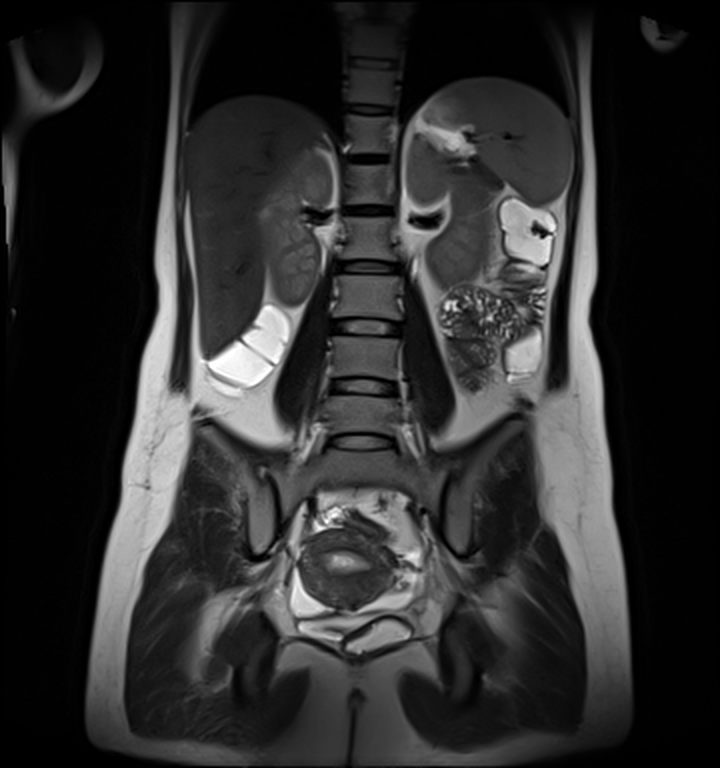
Coronal T2-weighted MRI of the abdomen and pelvis (MR enterography).
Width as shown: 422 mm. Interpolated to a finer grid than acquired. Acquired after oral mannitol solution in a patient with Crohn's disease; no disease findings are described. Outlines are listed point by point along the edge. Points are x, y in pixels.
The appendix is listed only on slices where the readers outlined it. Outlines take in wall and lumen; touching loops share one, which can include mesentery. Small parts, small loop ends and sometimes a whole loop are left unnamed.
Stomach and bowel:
- Stomach: outline 430,102 447,108 448,126 455,124 465,128 463,141 473,146 471,153 444,151 416,131 418,126 414,116
- Jejunum/ileum: outline 540,276 545,276 547,284 543,319 528,323 515,339 499,348 491,377 479,391 462,389 436,319 442,296 458,286 513,288
- Ascending colon: outline 266,302 281,308 291,320 287,349 259,385 244,389 239,395 224,395 214,387 206,360 247,330
- Descending colon: outline 506,196 517,196 530,206 545,208 557,220 553,255 545,275 521,285 510,285 500,277 506,256 500,245 496,208; outline 532,322 539,322 543,330 541,365 533,377 508,385 500,361 502,346 515,340
- Sigmoid colon: outline 334,504 345,504 363,512 391,532 389,539 382,543 373,535 335,523 324,523 320,512
- Rectum: outline 388,614 401,616 413,626 413,635 407,643 359,657 340,649 340,642 352,630